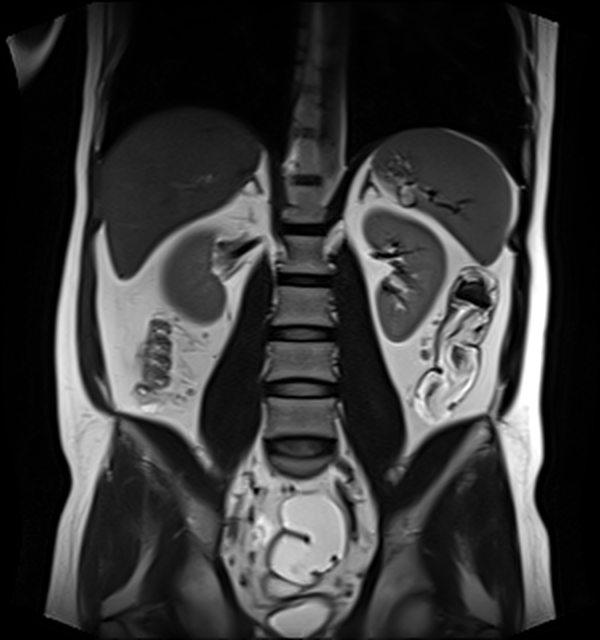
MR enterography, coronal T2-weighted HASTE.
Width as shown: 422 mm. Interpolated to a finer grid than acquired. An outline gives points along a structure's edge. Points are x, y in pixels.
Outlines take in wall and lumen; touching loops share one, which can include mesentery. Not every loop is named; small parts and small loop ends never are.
The slice passes through the stomach on the left side, the cecum on the right side, the ascending colon on the right side, the descending colon on the left side, the sigmoid colon and the rectum.
Stomach: outline 388,154 395,154 409,168 409,173 401,181 392,181 380,169 380,164.
Cecum: outline 140,382 155,390 155,399 159,404 155,411 144,411 134,395 134,386.
The ascending colon is seen at outline 154,314 169,318 173,326 169,374 171,381 167,387 157,391 140,379 140,366 136,361 136,350 146,335 148,320.
The descending colon lies at outline 464,266 489,270 497,278 499,299 481,344 481,369 475,385 447,419 426,423 412,411 410,402 418,378 432,363 434,332 446,313 448,290.
The sigmoid colon occupies outline 302,492 325,494 345,510 349,531 347,555 341,561 336,561 321,547 310,545 291,527 280,529 280,504.
The rectum lies at outline 286,528 291,528 310,546 327,552 337,562 313,588 314,592 323,592 331,600 335,613 325,629 311,639 280,639 264,623 266,614 278,605 275,599 266,597 260,587 260,580 266,573 264,556 274,530.